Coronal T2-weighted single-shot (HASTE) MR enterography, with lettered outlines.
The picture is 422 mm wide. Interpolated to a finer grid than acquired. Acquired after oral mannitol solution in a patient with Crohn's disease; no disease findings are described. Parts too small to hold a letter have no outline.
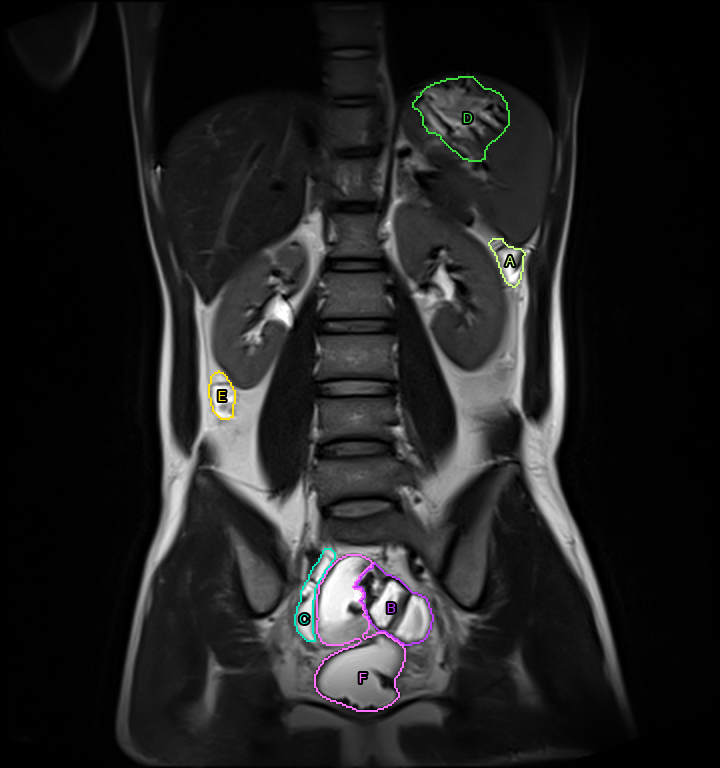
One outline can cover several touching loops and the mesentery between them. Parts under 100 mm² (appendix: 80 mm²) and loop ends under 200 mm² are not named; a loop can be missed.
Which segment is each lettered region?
A: descending colon
B: sigmoid colon
C: small intestine (jejunum and ileum)
D: stomach
E: ascending colon
F: rectum